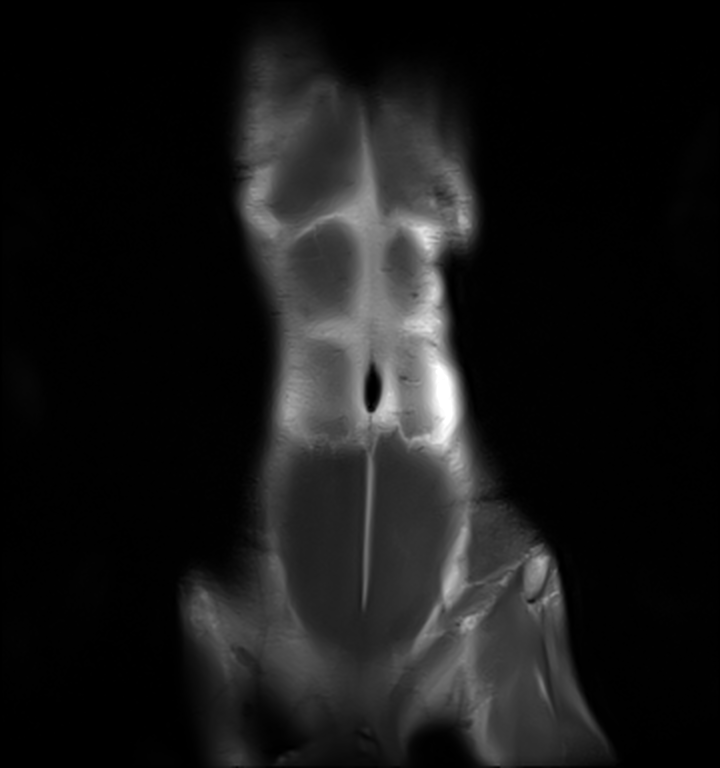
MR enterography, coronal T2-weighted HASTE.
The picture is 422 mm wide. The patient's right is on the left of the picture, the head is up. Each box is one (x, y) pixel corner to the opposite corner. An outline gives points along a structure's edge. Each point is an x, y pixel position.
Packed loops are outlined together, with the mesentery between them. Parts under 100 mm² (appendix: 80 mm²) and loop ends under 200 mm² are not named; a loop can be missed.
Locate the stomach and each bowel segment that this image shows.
No stomach, small bowel, colon or rectum is identified on this slice.